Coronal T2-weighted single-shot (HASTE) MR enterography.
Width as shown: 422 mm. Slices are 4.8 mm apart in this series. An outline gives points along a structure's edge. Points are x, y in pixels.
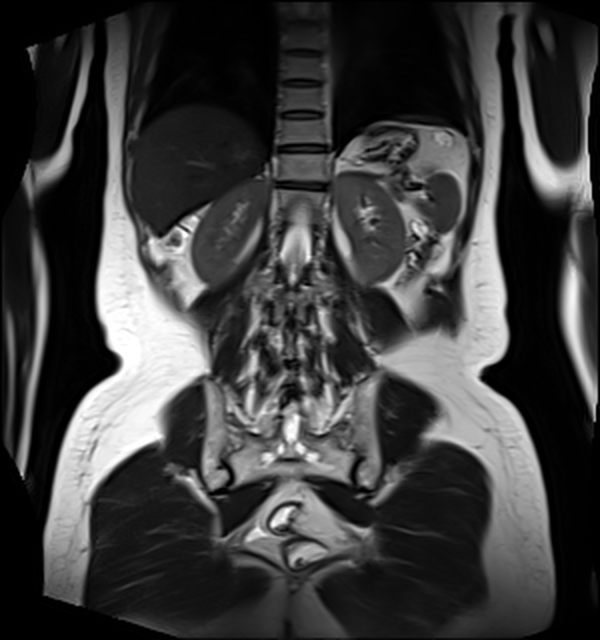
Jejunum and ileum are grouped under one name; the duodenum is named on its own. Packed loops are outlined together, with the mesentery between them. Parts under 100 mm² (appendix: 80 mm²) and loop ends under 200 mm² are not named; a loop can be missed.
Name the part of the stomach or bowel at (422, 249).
Descending colon.
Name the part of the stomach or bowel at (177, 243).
Ascending colon.
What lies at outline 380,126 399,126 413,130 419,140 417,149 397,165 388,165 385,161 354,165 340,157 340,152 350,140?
Stomach.
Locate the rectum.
Outline 288,500 297,500 303,504 295,514 293,531 311,536 329,548 323,561 299,571 288,569 280,553 280,544 291,538 292,534 274,535 266,529 268,514 278,504.
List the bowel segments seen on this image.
Seen on this image: the stomach on the left side, the ascending colon on the right side, the descending colon on the left side and the rectum.